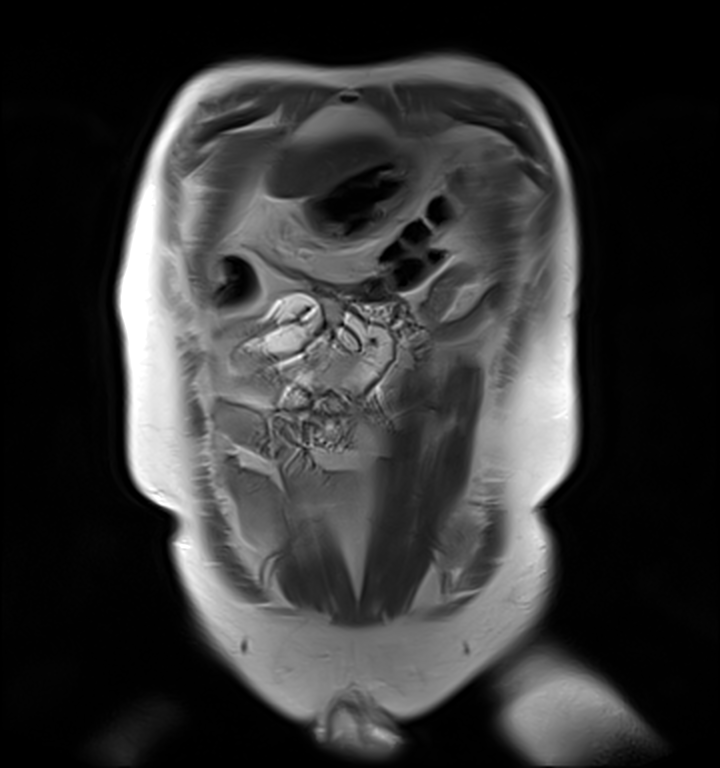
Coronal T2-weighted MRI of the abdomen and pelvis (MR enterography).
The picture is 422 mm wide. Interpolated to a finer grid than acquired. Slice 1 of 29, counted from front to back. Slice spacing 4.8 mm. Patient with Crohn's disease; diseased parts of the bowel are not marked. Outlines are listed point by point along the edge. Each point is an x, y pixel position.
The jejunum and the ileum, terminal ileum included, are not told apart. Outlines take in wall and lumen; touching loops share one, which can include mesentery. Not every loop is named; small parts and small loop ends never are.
The slice passes through the stomach, the jejunum/ileum on both sides, the transverse colon on both sides and the sigmoid colon on the left side.
The stomach is seen at outline 378,162 399,162 409,172 409,181 399,197 390,197 381,204 387,210 383,221 347,241 316,235 306,223 304,202 356,170.
Jejunum/ileum, 2 separate parts: outline 226,254 241,254 261,274 263,293 257,303 218,313 214,309 214,288 224,281 222,258; outline 460,262 467,264 475,277 461,286 443,321 451,322 465,314 492,282 497,284 495,299 473,331 429,344 429,365 425,371 416,369 410,346 401,335 397,336 389,369 379,385 363,396 361,421 351,436 349,455 334,453 319,464 326,470 349,470 353,474 349,485 355,491 318,493 307,498 305,507 300,507 296,499 293,507 286,505 281,512 287,522 285,527 280,527 272,515 265,493 253,505 244,501 238,509 230,497 234,484 224,471 228,454 235,454 240,464 263,472 278,490 282,487 282,472 269,459 256,457 249,447 234,441 216,425 218,398 232,404 253,404 267,424 270,402 282,387 268,371 261,351 230,351 232,342 262,333 264,324 256,321 256,312 269,306 282,292 303,288 323,304 325,325 332,338 346,313 344,304 372,296 401,298 421,324 422,302 432,282.
Transverse colon: outline 432,192 440,196 445,194 461,214 433,244 440,252 449,252 451,257 405,295 372,295 355,301 316,297 295,277 280,275 268,265 271,260 282,268 293,268 332,284 345,284 370,272 379,272 380,254 396,241 408,222 418,219 422,202.
The sigmoid colon is seen at outline 464,512 471,514 472,524 479,524 479,533 471,542 467,559 459,567 440,567 440,560 450,549 448,526.